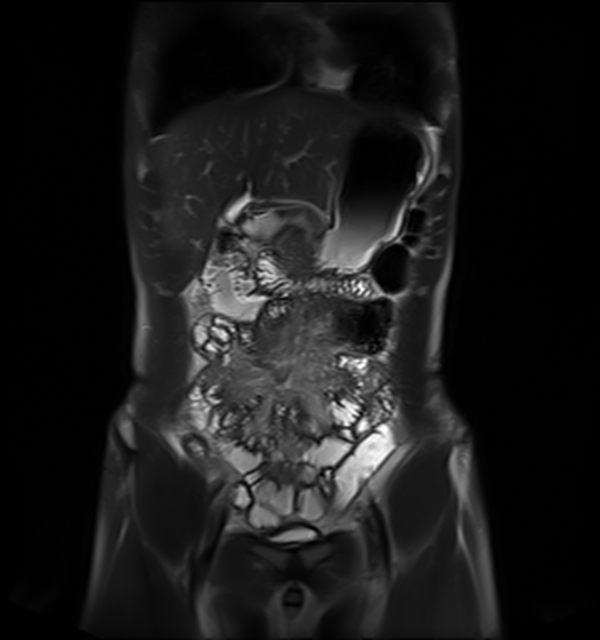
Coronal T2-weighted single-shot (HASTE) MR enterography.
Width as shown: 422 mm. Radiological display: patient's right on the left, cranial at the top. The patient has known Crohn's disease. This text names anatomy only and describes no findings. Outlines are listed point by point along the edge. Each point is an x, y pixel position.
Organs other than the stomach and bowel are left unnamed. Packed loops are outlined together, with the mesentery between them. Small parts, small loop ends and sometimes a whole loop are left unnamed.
{"stomach": "outline 372,120 395,122 419,130 431,148 431,171 407,210 403,231 377,252 367,271 355,277 318,273 310,244 291,225 284,225 271,243 258,243 242,235 234,224 250,205 252,194 270,204 307,206 317,214 321,227 327,226 348,144 354,132", "duodenum": "outline 246,190 253,196 249,205 233,225 226,223 222,219 224,204", "small intestine": "outline 284,226 291,226 309,244 318,274 331,274 336,278 365,276 371,280 373,295 365,301 340,299 329,313 316,311 313,305 298,301 285,323 275,332 277,339 261,356 261,363 255,355 246,353 234,343 229,366 231,397 238,402 252,396 261,398 261,403 251,412 258,432 268,429 274,402 289,404 297,400 308,414 327,418 322,390 330,382 339,384 342,381 340,374 330,367 334,354 375,354 385,348 389,352 397,407 391,419 374,425 335,466 325,511 319,519 306,521 292,515 275,529 254,529 228,499 228,486 240,476 214,455 213,459 223,468 221,477 214,479 196,467 194,460 182,449 184,436 194,431 186,421 186,390 206,363 194,351 190,332 200,318 210,314 223,316 242,326 255,324 260,319 270,296 258,287 252,264 260,250 274,245 276,234, excluding the area inside outline 282,434 289,434 293,440 295,448 293,457 288,457 280,447 278,436 and outline 206,436 209,436 209,437 213,440 213,441 211,442 211,443 213,444 213,447 208,443 208,440 206,439", "transverse colon": "outline 222,226 231,228 239,236 257,289 269,298 251,323 238,323 216,315 210,309 208,294 202,285 202,268 210,244 216,230; outline 414,206 421,206 427,212 427,231 419,245 411,250 405,289 387,296 393,302 395,325 385,347 375,353 360,353 336,343 330,337 330,318 336,302 365,302 384,295 376,287 370,268 386,244 397,242 402,237 406,216", "sigmoid colon": "outline 380,422 391,422 397,442 395,451 365,484 345,513 332,513 332,476 336,466"}